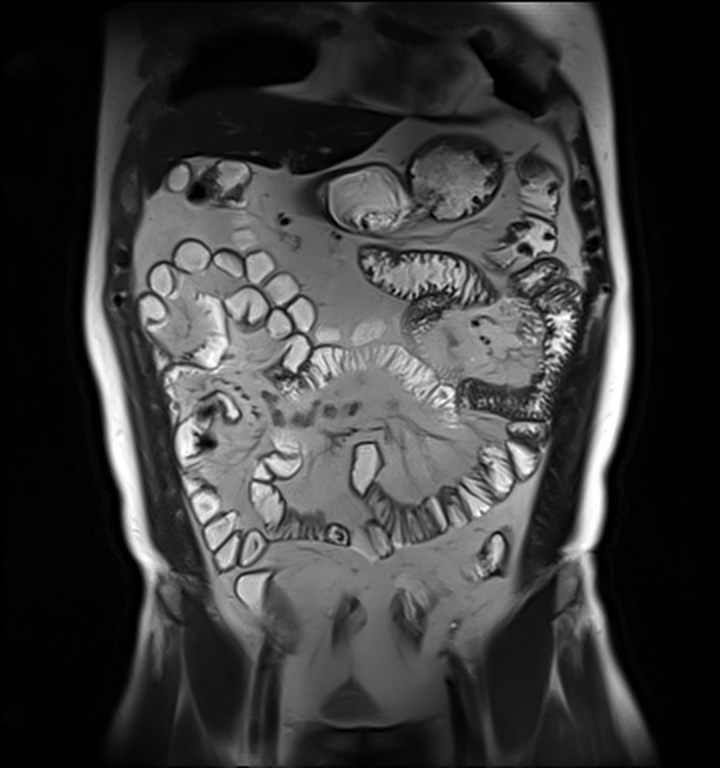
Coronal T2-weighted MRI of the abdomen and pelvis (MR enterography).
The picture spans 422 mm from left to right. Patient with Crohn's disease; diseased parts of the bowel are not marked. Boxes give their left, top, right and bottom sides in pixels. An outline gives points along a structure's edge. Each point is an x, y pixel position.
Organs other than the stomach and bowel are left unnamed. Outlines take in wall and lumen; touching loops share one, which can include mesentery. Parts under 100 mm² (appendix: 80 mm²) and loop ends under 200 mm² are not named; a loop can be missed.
This slice shows the stomach on both sides, the small intestine on both sides, the transverse colon on both sides and the sigmoid colon on both sides.
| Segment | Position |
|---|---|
| stomach | box left=298, top=136, right=503, bottom=237 |
| small intestine | outline (186, 238) (201, 240) (210, 250) (231, 248) (245, 256) (247, 277) (285, 312) (310, 350) (338, 344) (353, 348) (354, 342) (401, 344) (448, 384) (475, 376) (490, 384) (516, 388) (530, 381) (538, 369) (542, 350) (522, 343) (516, 335) (524, 302) (510, 293) (508, 274) (542, 256) (561, 260) (583, 292) (583, 311) (575, 351) (563, 368) (553, 398) (551, 429) (535, 473) (520, 481) (505, 501) (494, 505) (483, 517) (463, 527) (452, 527) (435, 539) (408, 545) (385, 559) (368, 559) (353, 545) (272, 541) (259, 562) (265, 567) (218, 573) (180, 483) (180, 470) (172, 451) (170, 398) (150, 359) (150, 340) (136, 311) (136, 300) (146, 289) (148, 268) (169, 260) (174, 246), excluding the area inside outline (210, 270) (232, 282) (239, 282) (239, 285) (225, 295) (195, 292) (193, 301) (203, 314) (205, 335) (193, 349) (184, 351) (176, 359) (158, 339) (170, 321) (168, 304) (178, 297) (180, 288) (192, 276) and outline (230, 326) (244, 334) (265, 332) (281, 344) (281, 355) (263, 370) (275, 390) (263, 394) (270, 404) (278, 396) (301, 404) (323, 392) (340, 376) (373, 364) (383, 368) (412, 398) (427, 404) (448, 424) (455, 424) (462, 412) (503, 418) (505, 439) (503, 443) (482, 443) (477, 461) (467, 473) (455, 483) (444, 483) (419, 503) (396, 501) (376, 481) (384, 467) (384, 454) (375, 441) (354, 443) (347, 485) (369, 510) (361, 539) (356, 543) (352, 530) (343, 523) (326, 521) (319, 513) (298, 513) (288, 505) (276, 482) (293, 478) (302, 469) (304, 454) (300, 440) (286, 425) (282, 410) (274, 407) (271, 415) (279, 431) (271, 438) (273, 447) (255, 460) (247, 482) (247, 499) (263, 527) (242, 529) (240, 514) (222, 507) (216, 486) (200, 473) (200, 458) (218, 447) (212, 428) (218, 422) (226, 426) (237, 424) (242, 419) (240, 406) (229, 393) (214, 389) (200, 397) (187, 415) (182, 415) (174, 397) (178, 382) (198, 374) (213, 374) (230, 357); outline (362, 244) (459, 254) (489, 278) (499, 297) (489, 305) (450, 305) (425, 333) (414, 337) (400, 323) (408, 304) (374, 287) (362, 275) (356, 261); box left=486, top=248, right=513, bottom=269 |
| transverse colon | outline (218, 160) (239, 160) (251, 168) (251, 181) (243, 192) (249, 214) (247, 227) (255, 234) (259, 247) (275, 260) (277, 269) (291, 272) (297, 278) (299, 291) (305, 292) (317, 304) (319, 327) (335, 328) (339, 332) (337, 345) (310, 349) (306, 338) (294, 329) (286, 312) (248, 277) (246, 254) (238, 247) (232, 233) (231, 207) (218, 207) (213, 203) (192, 205) (184, 199) (182, 190) (190, 172) (197, 172); box left=500, top=150, right=563, bottom=257 |
| sigmoid colon | outline (268, 568) (279, 568) (283, 572) (277, 583) (281, 595) (299, 618) (297, 627) (303, 643) (297, 651) (284, 651) (278, 645) (274, 629) (274, 618) (278, 614) (271, 607) (254, 621) (246, 606) (230, 591) (230, 580) (242, 570) (259, 572); box left=332, top=594, right=367, bottom=653; box left=394, top=574, right=435, bottom=657; box left=470, top=526, right=511, bottom=581 |